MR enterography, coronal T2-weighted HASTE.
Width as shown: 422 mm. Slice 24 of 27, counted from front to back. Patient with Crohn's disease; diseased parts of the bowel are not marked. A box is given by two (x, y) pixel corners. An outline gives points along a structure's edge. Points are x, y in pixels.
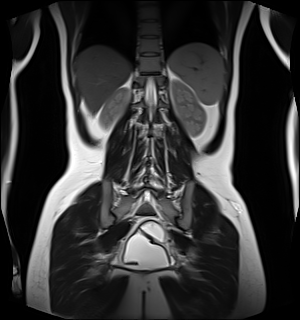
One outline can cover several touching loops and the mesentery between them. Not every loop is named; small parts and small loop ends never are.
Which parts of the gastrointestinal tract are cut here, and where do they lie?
This slice shows the sigmoid colon and the rectum.
The sigmoid colon is seen at outline (146, 220) (154, 220) (162, 226) (164, 230) (164, 240) (162, 242) (156, 241) (152, 236) (152, 233) (144, 229) (144, 221).
The rectum occupies box (122, 222)-(169, 270).